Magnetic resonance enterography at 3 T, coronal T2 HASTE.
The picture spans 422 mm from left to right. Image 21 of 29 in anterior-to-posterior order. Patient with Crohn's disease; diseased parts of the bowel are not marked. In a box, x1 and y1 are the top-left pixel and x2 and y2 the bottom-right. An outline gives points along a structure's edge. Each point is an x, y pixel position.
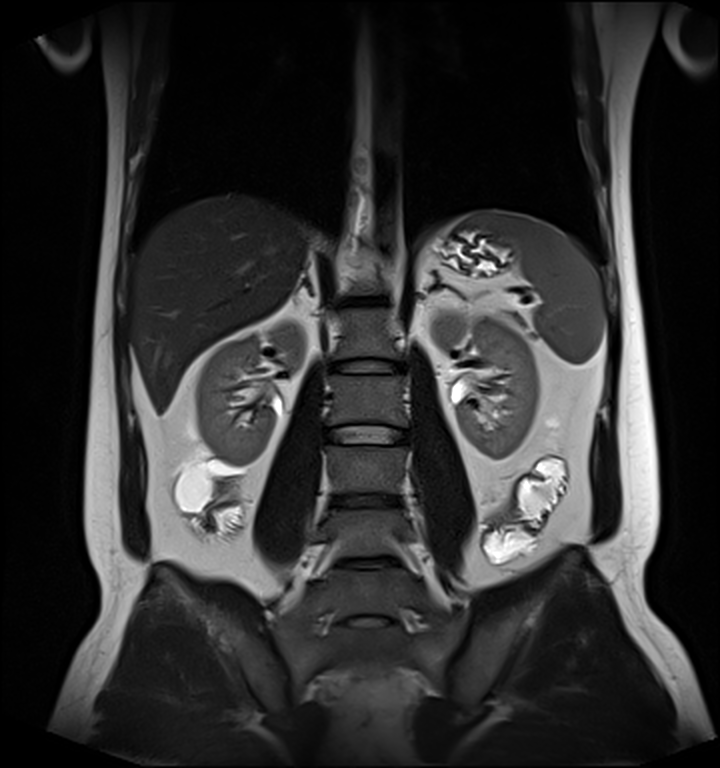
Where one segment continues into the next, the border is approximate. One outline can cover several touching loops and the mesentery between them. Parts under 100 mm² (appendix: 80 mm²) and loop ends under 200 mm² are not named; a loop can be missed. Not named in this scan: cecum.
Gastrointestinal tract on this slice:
- Stomach: box x1=430 y1=222 x2=515 y2=279
- Small intestine: outline 232,492 239,492 243,506 241,535 227,543 198,543 194,534 186,529 184,520 203,512 216,499 214,496 227,496
- Ascending colon: box x1=172 y1=444 x2=245 y2=517
- Descending colon: outline 546,454 557,454 567,462 569,479 565,493 549,514 537,538 537,547 529,555 494,565 480,549 484,520 506,501 514,480